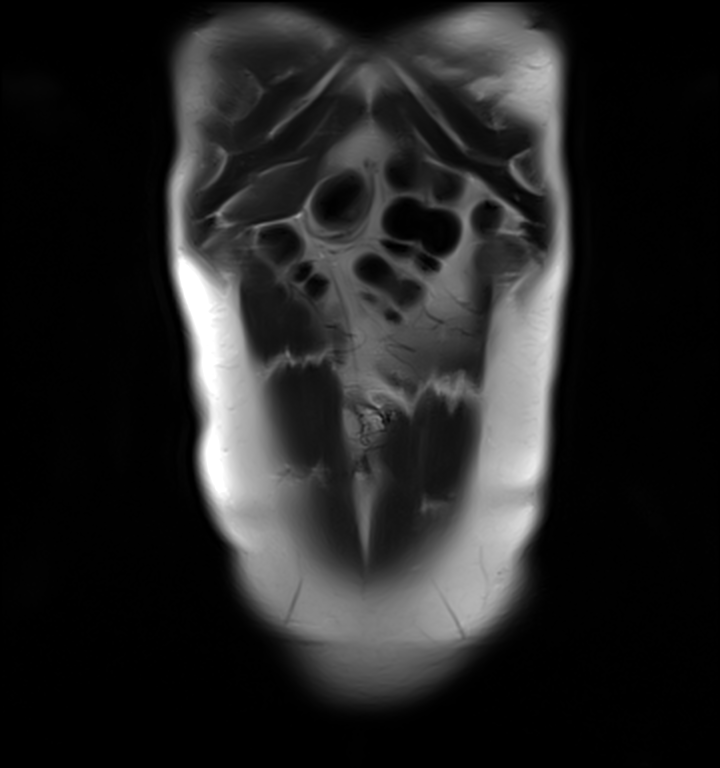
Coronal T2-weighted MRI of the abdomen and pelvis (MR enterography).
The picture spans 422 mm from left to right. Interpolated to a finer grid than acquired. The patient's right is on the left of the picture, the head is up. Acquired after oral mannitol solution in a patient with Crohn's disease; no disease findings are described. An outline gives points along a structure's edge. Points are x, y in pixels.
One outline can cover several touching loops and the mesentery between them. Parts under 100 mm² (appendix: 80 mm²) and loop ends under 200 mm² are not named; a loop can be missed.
Seen on this image: the stomach, the small intestine and the transverse colon on both sides.
The stomach lies at outline 342,170 355,170 363,176 371,188 371,207 349,229 326,229 314,221 310,202 316,188.
The small intestine is seen at outline 350,396 365,398 383,418 383,437 377,445 360,445 362,418 352,413.
The transverse colon lies in 6 separate regions: outline 274,224 289,224 299,232 303,240 299,257 287,263 276,263 266,253 258,236 266,226; outline 300,262 309,262 314,274 321,274 329,280 323,297 308,297 304,282 294,279 294,268; outline 366,254 383,258 402,278 417,280 423,286 423,295 415,303 402,307 385,289 362,281 354,266; outline 398,198 417,198 432,206 443,206 461,218 459,245 441,260 437,273 426,275 416,269 411,259 394,257 384,249 382,242 388,234 382,218 386,208; outline 394,158 409,158 428,170 441,168 461,176 461,195 451,203 438,203 421,183 411,189 392,187 384,166; outline 484,198 495,200 503,208 499,225 491,231 478,231 470,221 472,208.